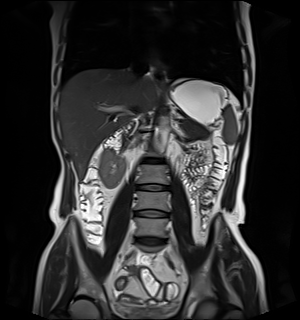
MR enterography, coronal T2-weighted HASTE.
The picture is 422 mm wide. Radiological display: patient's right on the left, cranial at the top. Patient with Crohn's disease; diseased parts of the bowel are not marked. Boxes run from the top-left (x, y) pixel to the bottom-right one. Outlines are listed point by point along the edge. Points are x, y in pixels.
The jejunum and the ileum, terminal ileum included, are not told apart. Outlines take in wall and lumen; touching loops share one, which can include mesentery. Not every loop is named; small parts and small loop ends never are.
This slice shows the stomach to the left of the midline, the duodenum, the small intestine on both sides of the midline, the ascending colon to the right of the midline, the descending colon to the left of the midline and the sigmoid colon.
The stomach occupies box (168, 79) to (228, 125).
Duodenum: outline 133,118 136,118 135,128 124,138 122,151 117,153 110,148 103,148 103,141 112,134 118,127 128,123.
The small intestine lies in 3 separate regions: outline 119,276 127,280 126,285 122,289 123,293 145,300 153,299 155,302 166,301 167,303 148,305 136,304 132,302 129,303 122,300 115,301 112,292 114,289 114,283; box (136, 254) to (150, 263); box (180, 142) to (211, 211).
The ascending colon occupies box (78, 154) to (104, 247).
Descending colon: outline 216,129 220,131 221,137 228,150 228,168 223,182 217,192 216,199 213,202 212,208 208,214 206,228 204,232 202,232 199,206 207,199 205,195 208,188 208,177 213,163 211,139 213,131.
The sigmoid colon is seen at outline 140,266 148,267 154,276 162,283 175,282 179,287 177,297 170,301 155,301 153,298 151,298 144,290 136,274 136,270.